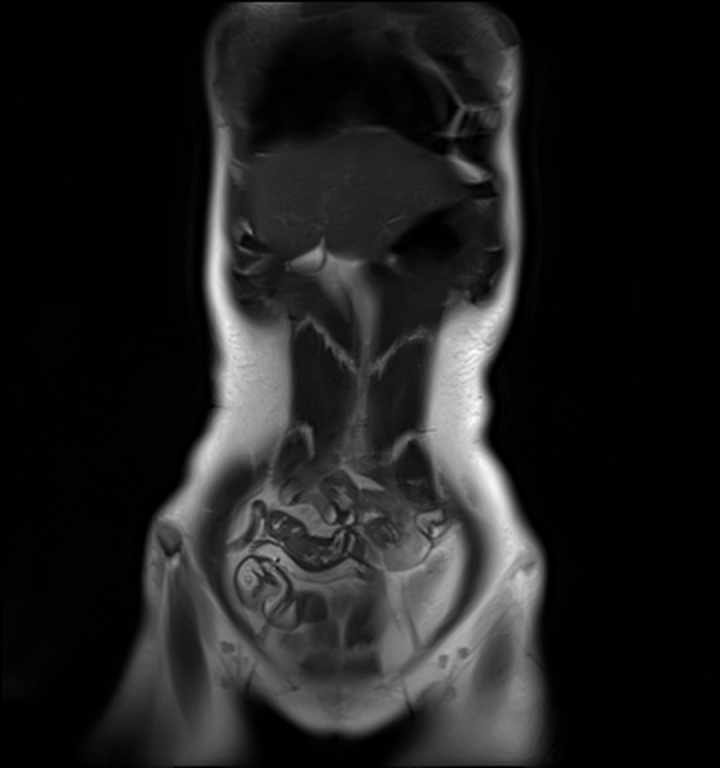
MR enterography, coronal T2-weighted HASTE.
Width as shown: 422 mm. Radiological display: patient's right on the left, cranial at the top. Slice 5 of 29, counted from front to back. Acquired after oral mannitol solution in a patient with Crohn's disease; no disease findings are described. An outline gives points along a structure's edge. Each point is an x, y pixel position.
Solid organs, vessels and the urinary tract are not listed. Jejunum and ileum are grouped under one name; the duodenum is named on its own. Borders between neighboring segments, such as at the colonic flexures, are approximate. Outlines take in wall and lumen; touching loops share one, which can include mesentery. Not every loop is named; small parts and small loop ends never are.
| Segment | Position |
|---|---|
| stomach | outline (458, 200) (463, 200) (463, 205) (447, 223) (459, 232) (465, 249) (441, 263) (426, 265) (420, 261) (413, 269) (400, 267) (398, 254) (388, 251) (388, 246) (428, 210) (451, 206) |
| small intestine | outline (322, 452) (337, 452) (341, 456) (341, 465) (319, 482) (319, 491) (337, 502) (340, 510) (357, 514) (366, 506) (377, 506) (389, 514) (392, 524) (405, 526) (412, 514) (441, 508) (451, 514) (455, 523) (433, 540) (431, 553) (415, 569) (376, 569) (369, 577) (348, 571) (329, 583) (306, 581) (286, 571) (296, 590) (319, 590) (327, 598) (327, 617) (321, 623) (302, 623) (295, 631) (286, 631) (240, 603) (234, 574) (242, 558) (252, 551) (254, 540) (270, 539) (264, 535) (264, 516) (274, 510) (299, 516) (312, 534) (329, 534) (336, 527) (328, 525) (309, 503) (282, 505) (278, 501) (282, 484) (302, 464) |
| appendix | outline (256, 498) (267, 502) (269, 513) (259, 522) (255, 537) (247, 547) (237, 551) (226, 551) (226, 544) (246, 529) (250, 521) (250, 504) |
| sigmoid colon | outline (432, 562) (439, 562) (443, 571) (433, 580) (427, 597) (418, 603) (414, 599) (414, 580) |